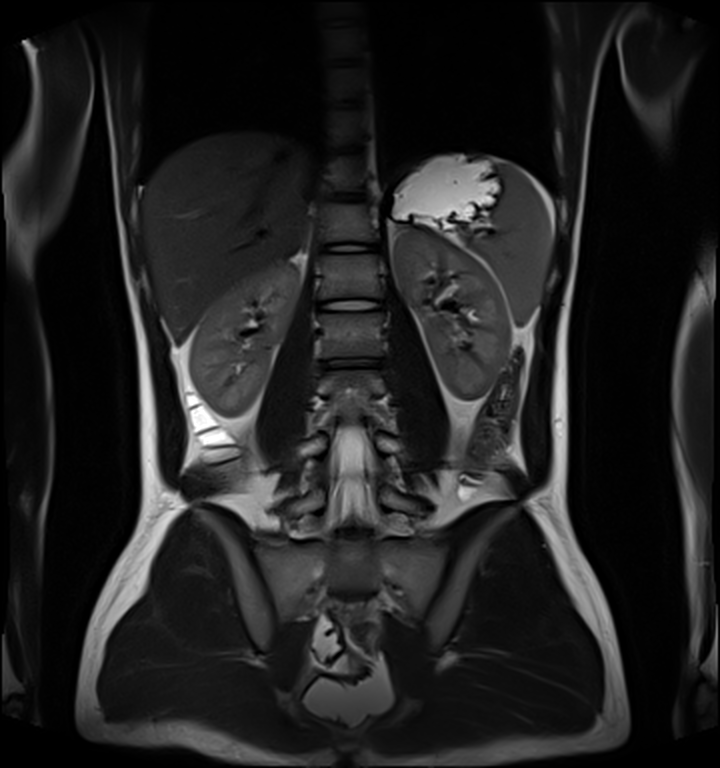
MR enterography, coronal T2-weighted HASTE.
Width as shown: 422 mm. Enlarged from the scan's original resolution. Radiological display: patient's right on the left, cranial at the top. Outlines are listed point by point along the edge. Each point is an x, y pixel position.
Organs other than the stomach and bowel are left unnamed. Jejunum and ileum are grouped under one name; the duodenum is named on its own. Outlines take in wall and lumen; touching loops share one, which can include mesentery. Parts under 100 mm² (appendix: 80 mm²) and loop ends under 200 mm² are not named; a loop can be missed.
The slice passes through the stomach on the patient's left, the small intestine, the ascending colon on the patient's right, the descending colon on the patient's left, the sigmoid colon and the rectum.
The stomach lies at outline 454,150 487,156 499,170 503,195 489,223 473,229 442,231 390,219 390,192 398,180 424,158.
The small intestine lies in 3 separate regions: outline 320,614 327,614 337,622 343,647 359,658 357,673 338,675 316,665 310,640 314,622; outline 366,618 377,620 381,626 375,638 377,649 383,652 381,657 366,649 350,631 354,624; outline 494,422 501,428 507,447 489,467 480,467 470,457 468,444 474,426.
The ascending colon occupies outline 184,366 199,395 241,448 239,473 233,481 202,459 200,446 190,431 182,397.
Descending colon, 2 separate parts: outline 460,472 485,474 485,483 467,501 460,501 456,497; outline 516,346 523,348 525,363 519,376 519,403 511,424 511,441 506,445 504,432 497,421 476,427 474,418 498,376 508,367 510,354.
The sigmoid colon lies at outline 342,624 349,626 353,637 366,650 387,662 385,671 370,671 364,667 364,662 348,649 340,637.
The rectum occupies outline 364,668 391,676 397,690 397,705 391,713 357,729 344,729 314,719 300,707 300,694 314,676 325,672 353,678.